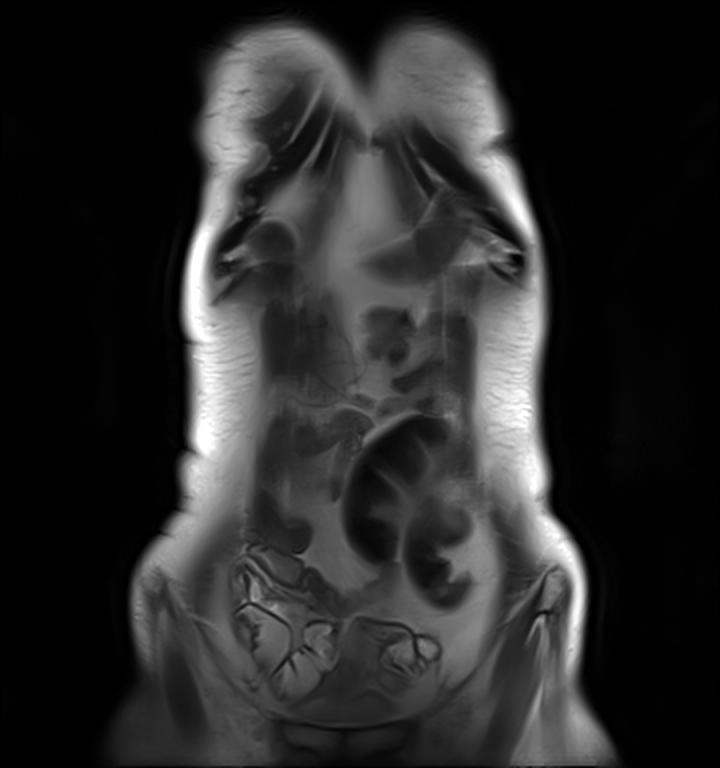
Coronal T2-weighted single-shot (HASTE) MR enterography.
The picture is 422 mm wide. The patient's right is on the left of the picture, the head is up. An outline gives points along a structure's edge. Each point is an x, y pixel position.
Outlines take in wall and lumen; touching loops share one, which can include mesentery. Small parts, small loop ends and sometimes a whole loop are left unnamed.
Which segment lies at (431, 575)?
Sigmoid colon.
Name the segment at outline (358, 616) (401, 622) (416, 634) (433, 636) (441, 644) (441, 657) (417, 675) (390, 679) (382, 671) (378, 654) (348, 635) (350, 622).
Small intestine.
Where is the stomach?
Outline (444, 194) (451, 196) (451, 207) (461, 212) (465, 224) (465, 235) (453, 261) (431, 281) (413, 287) (400, 287) (393, 279) (376, 273) (370, 264) (378, 256) (413, 242).
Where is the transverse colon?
Outline (376, 308) (405, 312) (409, 318) (409, 329) (403, 336) (407, 355) (399, 363) (374, 357) (368, 349) (374, 335) (368, 316).
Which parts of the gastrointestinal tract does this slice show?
This slice shows the stomach, the small intestine on both sides, the transverse colon and the sigmoid colon.